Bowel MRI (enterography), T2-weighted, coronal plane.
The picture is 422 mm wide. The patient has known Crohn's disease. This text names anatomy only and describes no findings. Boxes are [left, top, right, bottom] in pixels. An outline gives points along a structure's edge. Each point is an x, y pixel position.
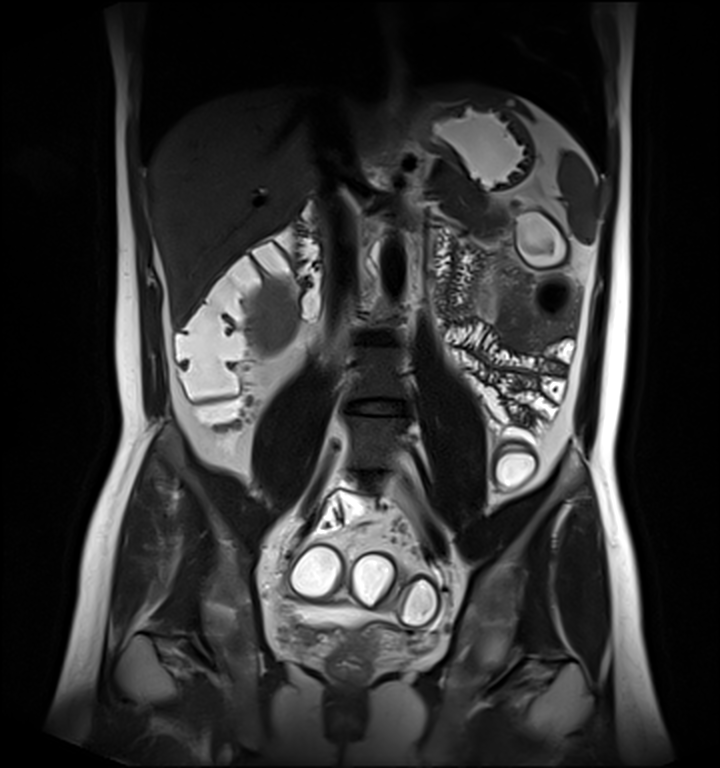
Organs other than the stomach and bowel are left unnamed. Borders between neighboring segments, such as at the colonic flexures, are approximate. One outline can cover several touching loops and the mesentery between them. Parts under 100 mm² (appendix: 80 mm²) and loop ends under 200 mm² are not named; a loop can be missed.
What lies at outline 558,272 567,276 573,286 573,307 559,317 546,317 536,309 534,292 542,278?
Descending colon.
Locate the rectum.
Box [324, 640, 373, 689].
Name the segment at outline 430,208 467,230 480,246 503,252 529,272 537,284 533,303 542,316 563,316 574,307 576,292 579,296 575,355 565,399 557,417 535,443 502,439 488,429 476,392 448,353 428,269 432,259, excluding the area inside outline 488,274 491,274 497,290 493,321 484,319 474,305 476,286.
Small intestine.
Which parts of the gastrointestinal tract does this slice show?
This slice shows the stomach on the patient's left, the duodenum on the patient's right, the small intestine, the ascending colon on the patient's right, the transverse colon on the patient's right, the descending colon on the patient's left, the sigmoid colon on both sides of the midline and the rectum.